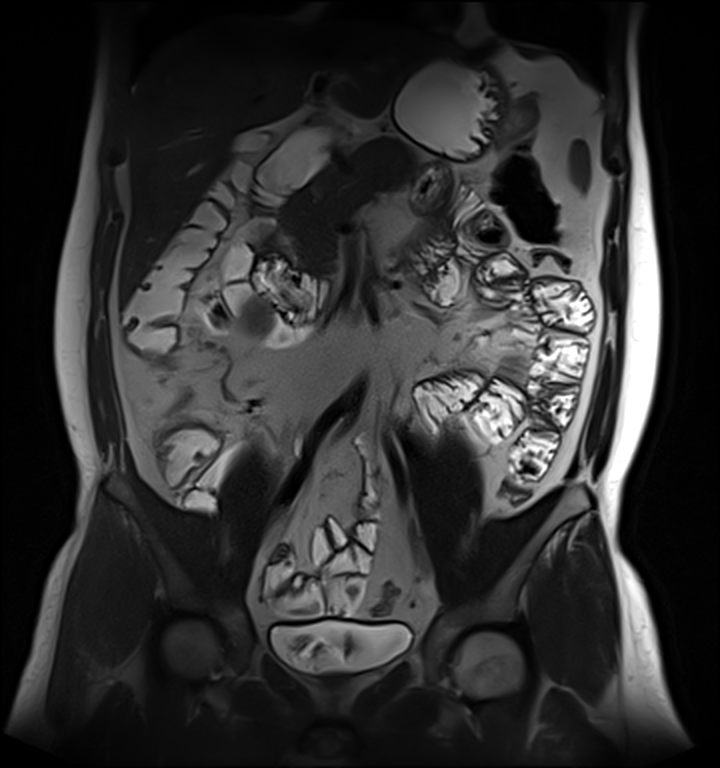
Bowel MRI (enterography), T2-weighted, coronal plane.
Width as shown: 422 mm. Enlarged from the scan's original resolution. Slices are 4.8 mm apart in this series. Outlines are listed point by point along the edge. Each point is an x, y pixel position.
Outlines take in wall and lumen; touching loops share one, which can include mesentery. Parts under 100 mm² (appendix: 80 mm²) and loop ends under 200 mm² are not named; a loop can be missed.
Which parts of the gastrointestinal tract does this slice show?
This slice shows the stomach on the patient's left, the duodenum on both sides of the midline, the small bowel on both sides of the midline, the cecum on the patient's right, the ascending colon on the patient's right, the transverse colon on the patient's right, the descending colon on the patient's left and the sigmoid colon.
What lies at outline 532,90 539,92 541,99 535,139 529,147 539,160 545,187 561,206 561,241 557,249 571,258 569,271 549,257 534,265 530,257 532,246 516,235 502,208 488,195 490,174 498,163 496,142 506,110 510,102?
Descending colon.
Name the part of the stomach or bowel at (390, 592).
Sigmoid colon.
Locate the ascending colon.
Outline 218,182 233,186 237,199 231,221 215,253 189,288 187,305 177,322 179,343 169,361 162,363 126,345 122,337 128,325 124,306 154,260.
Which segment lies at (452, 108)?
Stomach.